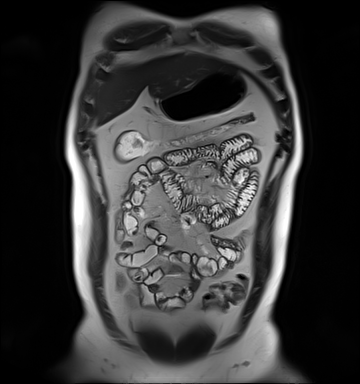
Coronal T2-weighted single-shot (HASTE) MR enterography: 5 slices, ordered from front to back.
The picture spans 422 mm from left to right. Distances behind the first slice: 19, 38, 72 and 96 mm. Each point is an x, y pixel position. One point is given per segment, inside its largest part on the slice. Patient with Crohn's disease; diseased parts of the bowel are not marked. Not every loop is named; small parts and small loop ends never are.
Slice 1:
Stomach (214, 92), jejunum/ileum (244, 202), transverse colon (130, 145), descending colon (244, 280), sigmoid colon (220, 295).
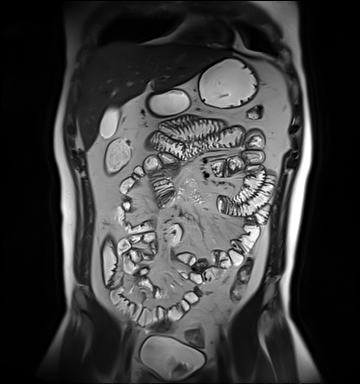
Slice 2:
Stomach (231, 82), jejunum/ileum (254, 235), ascending colon (112, 167), transverse colon (120, 148), descending colon (244, 272), sigmoid colon (195, 337).
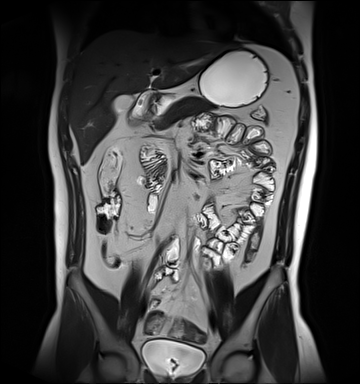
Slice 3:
Stomach (237, 78), duodenum (138, 114), jejunum/ileum (225, 255), appendix (117, 261), cecum (104, 221), ascending colon (111, 201), transverse colon (112, 159), descending colon (254, 240), sigmoid colon (182, 328).
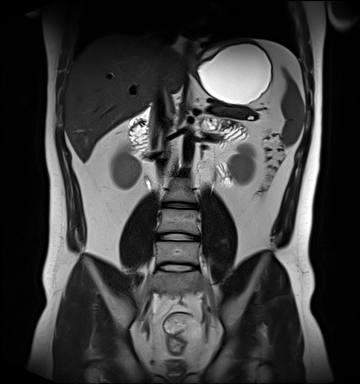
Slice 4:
Stomach (240, 73), duodenum (138, 135), jejunum/ileum (230, 133), descending colon (275, 155), sigmoid colon (178, 321), rectum (176, 367).
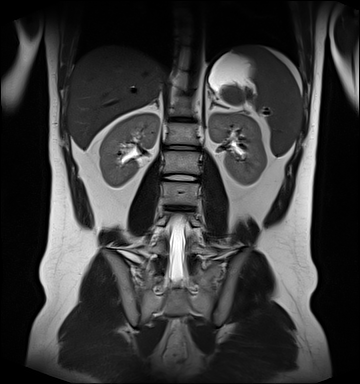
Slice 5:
Stomach (229, 68), rectum (175, 356).
Course from stomach to rectum: stomach on slices 1, 2, 3, 4 and 5; duodenum on slices 3 and 4; jejunum/ileum on slices 1, 2, 3 and 4; appendix on slice 3; cecum on slice 3; ascending colon on slices 2 and 3; transverse colon on slices 1, 2 and 3; descending colon on slices 1, 2, 3 and 4; sigmoid colon on slices 1, 2, 3 and 4; rectum on slices 4 and 5.